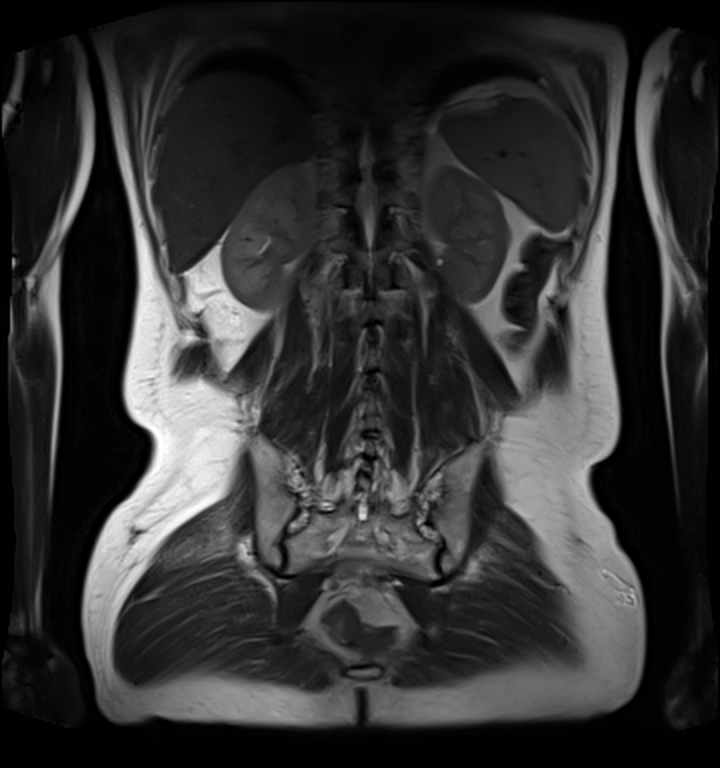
MR enterography, coronal T2-weighted HASTE.
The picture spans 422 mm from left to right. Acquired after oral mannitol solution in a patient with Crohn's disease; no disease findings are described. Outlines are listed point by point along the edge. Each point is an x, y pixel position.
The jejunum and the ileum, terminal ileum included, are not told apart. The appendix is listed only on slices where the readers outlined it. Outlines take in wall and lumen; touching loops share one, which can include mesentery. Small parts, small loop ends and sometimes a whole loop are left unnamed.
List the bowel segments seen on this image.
Seen on this image: the stomach to the left of the midline, the ascending colon to the right of the midline, the descending colon to the left of the midline and the rectum.
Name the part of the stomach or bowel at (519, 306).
Descending colon.
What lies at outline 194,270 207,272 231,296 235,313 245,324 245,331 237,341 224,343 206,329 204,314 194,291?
Ascending colon.
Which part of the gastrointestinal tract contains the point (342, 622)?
Rectum.
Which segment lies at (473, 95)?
Stomach.